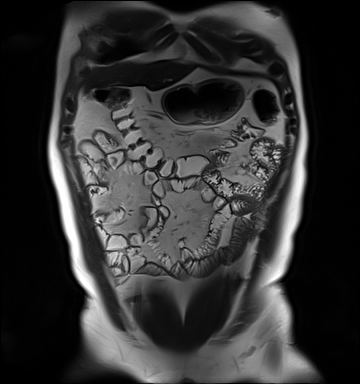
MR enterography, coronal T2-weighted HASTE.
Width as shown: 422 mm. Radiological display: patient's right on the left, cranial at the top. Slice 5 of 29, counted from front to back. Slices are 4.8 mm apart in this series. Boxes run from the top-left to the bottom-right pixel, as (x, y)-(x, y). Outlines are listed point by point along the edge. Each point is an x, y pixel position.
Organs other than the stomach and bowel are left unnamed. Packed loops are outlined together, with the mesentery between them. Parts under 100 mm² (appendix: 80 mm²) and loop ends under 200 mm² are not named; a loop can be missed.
The slice passes through the stomach, the jejunum/ileum on both sides of the midline, the transverse colon on both sides of the midline and the sigmoid colon to the left of the midline.
The stomach lies at box (161, 78)-(244, 125).
Jejunum/ileum: outline (97, 129) (110, 134) (120, 143) (121, 147) (124, 146) (124, 152) (130, 160) (138, 161) (145, 168) (151, 170) (165, 180) (168, 180) (171, 177) (188, 178) (190, 176) (203, 175) (210, 165) (210, 159) (207, 156) (208, 151) (214, 148) (224, 149) (229, 152) (230, 155) (224, 165) (217, 168) (220, 174) (232, 182) (238, 182) (244, 187) (250, 187) (260, 181) (256, 176) (241, 165) (251, 159) (249, 148) (257, 131) (262, 129) (264, 136) (272, 138) (277, 144) (281, 145) (281, 162) (274, 179) (273, 190) (265, 201) (262, 210) (260, 226) (245, 242) (240, 255) (230, 262) (219, 263) (204, 276) (188, 275) (182, 279) (178, 279) (166, 273) (159, 275) (146, 273) (122, 276) (113, 275) (105, 259) (104, 248) (97, 234) (93, 213) (98, 209) (109, 212) (122, 203) (125, 206) (123, 220) (120, 223) (103, 224) (102, 227) (109, 234) (127, 236) (137, 232) (145, 221) (139, 209) (141, 206) (151, 204) (151, 189) (144, 185) (139, 174) (129, 172) (121, 166) (107, 172) (108, 192) (106, 194) (89, 195) (81, 171) (80, 159) (82, 154) (79, 149) (79, 144) (83, 139) (90, 139) (92, 133), excluding the area inside outline (190, 189) (198, 191) (201, 200) (210, 204) (214, 211) (209, 220) (202, 242) (191, 249) (186, 245) (186, 238) (180, 237) (177, 241) (179, 258) (173, 260) (160, 248) (158, 241) (158, 237) (171, 214) (170, 209) (162, 202) (162, 200) (167, 192) (182, 193), outline (233, 216) (234, 216) (234, 218) (228, 243) (226, 245) (219, 246) (222, 229) and outline (143, 244) (147, 245) (151, 249) (153, 253) (151, 258) (148, 258) (142, 252).
The transverse colon lies in 3 separate regions: outline (112, 86) (122, 86) (131, 91) (134, 116) (143, 129) (145, 137) (153, 146) (159, 147) (164, 156) (177, 159) (180, 156) (204, 155) (209, 162) (207, 168) (201, 174) (190, 175) (188, 177) (171, 176) (168, 179) (165, 179) (159, 173) (145, 167) (144, 164) (138, 160) (130, 159) (125, 152) (122, 135) (110, 118) (110, 109) (95, 100) (92, 94) (97, 88); outline (243, 117) (246, 118) (252, 125) (259, 128) (254, 136) (242, 141) (238, 141) (236, 145) (232, 147) (218, 147) (217, 142) (223, 138) (227, 138) (229, 131) (234, 128); box (251, 88)-(279, 125).
Sigmoid colon: box (212, 272)-(243, 295).